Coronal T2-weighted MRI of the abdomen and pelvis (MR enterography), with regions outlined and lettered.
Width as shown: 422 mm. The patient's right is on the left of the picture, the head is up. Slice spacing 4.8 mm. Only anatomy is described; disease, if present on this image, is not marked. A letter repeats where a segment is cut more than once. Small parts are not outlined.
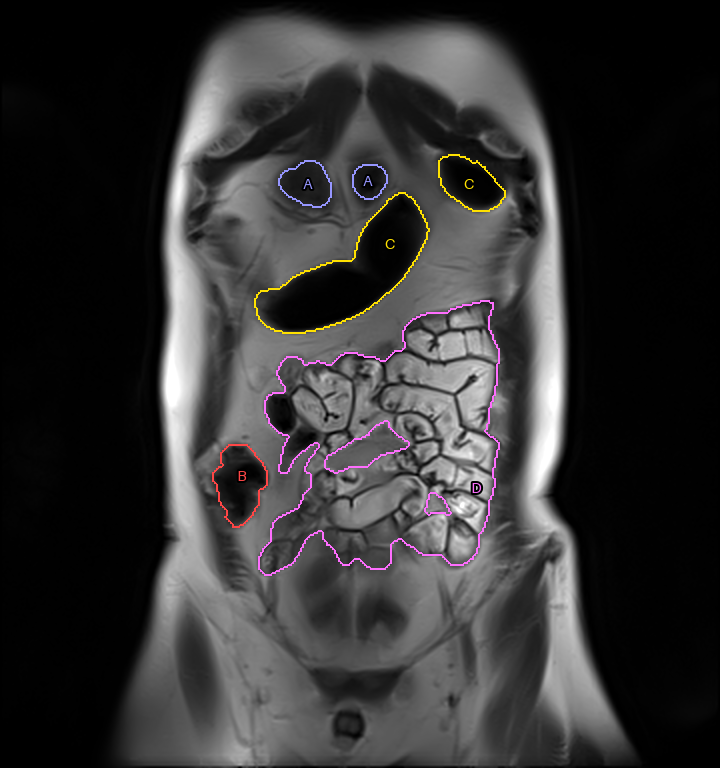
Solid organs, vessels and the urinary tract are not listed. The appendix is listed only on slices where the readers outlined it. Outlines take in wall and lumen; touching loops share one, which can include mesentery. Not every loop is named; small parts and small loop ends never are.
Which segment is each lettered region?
A: stomach
B: cecum
C: transverse colon
D: small intestine